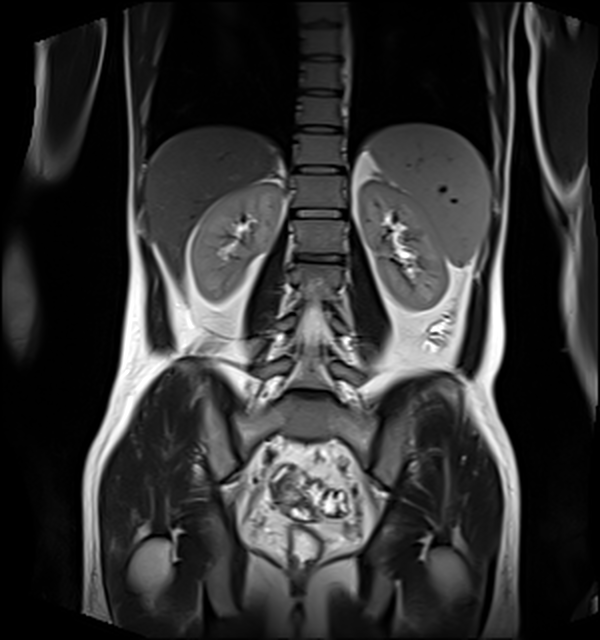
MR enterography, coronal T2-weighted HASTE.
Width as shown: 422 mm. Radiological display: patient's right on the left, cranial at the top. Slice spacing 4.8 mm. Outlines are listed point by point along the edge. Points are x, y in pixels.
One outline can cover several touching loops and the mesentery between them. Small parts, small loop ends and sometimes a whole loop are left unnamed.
Seen on this image: the descending colon to the left of the midline, the sigmoid colon and the rectum.
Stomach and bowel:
- Descending colon: outline 448,302 455,302 457,308 451,337 439,353 426,353 420,347 426,328 440,315
- Sigmoid colon: outline 288,462 299,466 312,478 323,480 330,488 345,490 353,500 351,511 345,517 334,519 322,515 320,519 305,505 290,505 285,512 287,515 280,513 272,497 270,480 276,468
- Rectum: outline 290,506 305,506 319,518 317,523 305,524 323,540 319,561 307,569 296,569 288,555 288,530 300,523 288,517 286,512